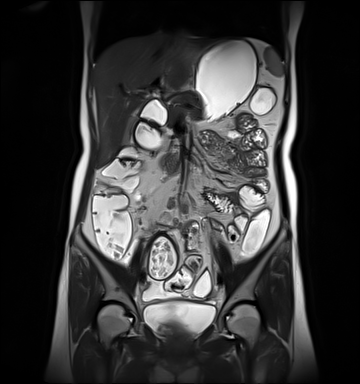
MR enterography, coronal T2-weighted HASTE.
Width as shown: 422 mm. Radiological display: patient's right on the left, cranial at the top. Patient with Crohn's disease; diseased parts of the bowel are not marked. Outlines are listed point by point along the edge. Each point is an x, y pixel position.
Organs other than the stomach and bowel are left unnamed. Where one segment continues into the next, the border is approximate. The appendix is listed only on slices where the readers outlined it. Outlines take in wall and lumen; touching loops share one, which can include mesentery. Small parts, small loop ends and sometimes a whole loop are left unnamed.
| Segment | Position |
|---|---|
| stomach | outline (140, 119) (159, 126) (162, 133) (167, 139) (166, 148) (162, 153) (151, 153) (139, 147) (134, 142) (133, 128); outline (230, 39) (244, 39) (254, 47) (259, 63) (256, 87) (247, 99) (230, 114) (222, 117) (212, 125) (196, 125) (196, 122) (204, 119) (204, 107) (194, 89) (194, 73) (197, 61) (207, 49) |
| duodenum | outline (152, 98) (160, 99) (168, 110) (168, 119) (164, 125) (158, 125) (140, 118) (138, 115) (141, 107); outline (171, 153) (177, 154) (177, 164) (172, 173) (165, 173) (159, 164) (159, 159) |
| jejunum/ileum | outline (159, 233) (168, 234) (177, 244) (179, 249) (179, 267) (188, 255) (192, 253) (196, 253) (201, 257) (202, 264) (200, 269) (196, 271) (194, 282) (182, 292) (167, 291) (163, 287) (162, 281) (148, 276) (147, 261) (150, 247) (152, 240); outline (241, 112) (249, 113) (256, 119) (258, 125) (267, 135) (268, 144) (265, 151) (268, 160) (267, 178) (270, 187) (265, 194) (268, 198) (266, 208) (258, 210) (248, 219) (238, 241) (229, 243) (222, 238) (217, 231) (209, 227) (202, 227) (200, 221) (202, 217) (207, 216) (216, 219) (225, 227) (233, 219) (233, 215) (216, 211) (209, 202) (204, 200) (201, 192) (204, 187) (207, 187) (219, 194) (234, 191) (237, 193) (239, 187) (247, 184) (249, 181) (230, 168) (218, 152) (205, 151) (197, 139) (197, 134) (201, 130) (210, 129) (226, 140) (237, 140) (242, 136) (242, 133) (236, 127) (234, 120) |
| cecum | outline (94, 232) (98, 232) (110, 240) (117, 240) (127, 244) (131, 243) (135, 238) (137, 243) (133, 249) (131, 259) (127, 263) (117, 263) (113, 258) (106, 255) (99, 248) |
| ascending colon | outline (97, 179) (105, 185) (114, 185) (127, 194) (129, 198) (128, 211) (132, 219) (133, 229) (132, 239) (129, 243) (110, 239) (98, 231) (93, 230) (91, 197) (94, 183) |
| transverse colon | outline (127, 145) (135, 146) (142, 154) (142, 164) (138, 173) (139, 183) (136, 187) (140, 189) (143, 195) (140, 201) (133, 199) (129, 193) (114, 184) (105, 184) (101, 178) (100, 172) (102, 168) (113, 160) (118, 152); outline (235, 127) (241, 133) (241, 136) (235, 140) (227, 139) (227, 131); outline (259, 85) (272, 87) (277, 98) (273, 108) (263, 115) (257, 115) (249, 108) (250, 98) |
| descending colon | outline (268, 207) (271, 210) (271, 218) (268, 227) (252, 226) (251, 222) (253, 219) (259, 212) |
| sigmoid colon | outline (190, 220) (197, 220) (199, 222) (199, 249) (194, 252) (187, 252) (185, 250) (185, 240) (181, 233) (183, 226); outline (206, 268) (209, 270) (211, 276) (211, 291) (203, 298) (197, 298) (192, 294) (193, 285); outline (250, 224) (254, 228) (263, 228) (265, 230) (265, 238) (262, 245) (253, 255) (244, 257) (240, 253) (241, 243) (247, 226) |